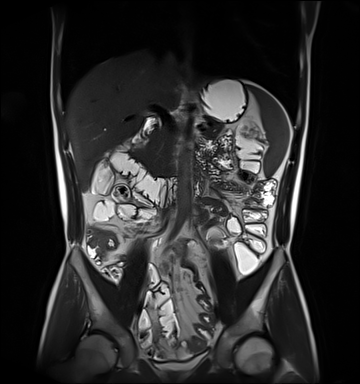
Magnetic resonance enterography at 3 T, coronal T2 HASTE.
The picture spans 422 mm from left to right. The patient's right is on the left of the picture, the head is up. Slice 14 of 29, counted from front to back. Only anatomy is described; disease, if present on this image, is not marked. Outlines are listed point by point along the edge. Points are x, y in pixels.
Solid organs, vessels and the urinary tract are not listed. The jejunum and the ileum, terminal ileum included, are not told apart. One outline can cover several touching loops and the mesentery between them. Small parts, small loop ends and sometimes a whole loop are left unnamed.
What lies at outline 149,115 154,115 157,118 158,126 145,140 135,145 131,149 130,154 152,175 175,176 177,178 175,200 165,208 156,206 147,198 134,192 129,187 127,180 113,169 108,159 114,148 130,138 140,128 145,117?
Duodenum.
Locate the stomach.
Outline 223,77 238,79 245,85 248,93 247,107 242,116 233,123 222,123 206,115 199,99 199,92 204,85 214,79.
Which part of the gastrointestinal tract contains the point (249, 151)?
Descending colon.
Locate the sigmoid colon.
Outline 204,312 209,313 212,318 214,335 213,338 208,341 200,338 195,332 195,328 191,324 197,321 199,315; outline 201,293 210,299 211,306 209,309 204,309 196,301 197,295.
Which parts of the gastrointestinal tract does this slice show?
Seen on this image: the stomach on the left side, the duodenum on both sides, the jejunum/ileum on both sides, the cecum on the right side, the transverse colon on the right side, the descending colon on the left side and the sigmoid colon.